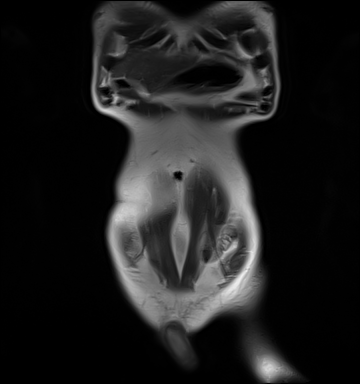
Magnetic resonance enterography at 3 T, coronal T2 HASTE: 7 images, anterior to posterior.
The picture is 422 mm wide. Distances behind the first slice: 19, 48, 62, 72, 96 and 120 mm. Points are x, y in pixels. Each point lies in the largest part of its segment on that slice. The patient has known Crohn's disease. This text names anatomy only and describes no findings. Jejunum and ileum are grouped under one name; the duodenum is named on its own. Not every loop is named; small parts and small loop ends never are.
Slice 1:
Stomach (214, 74).
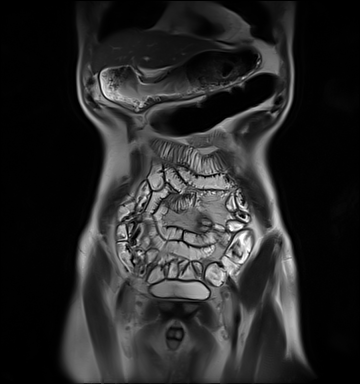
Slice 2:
Stomach (212, 69), jejunum/ileum (231, 228), transverse colon (182, 120), sigmoid colon (215, 273).
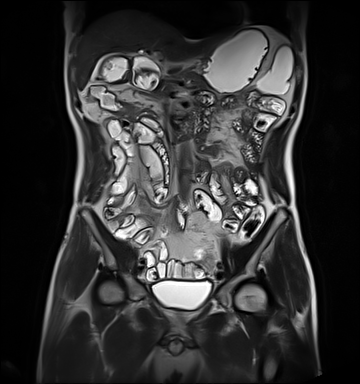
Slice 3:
Stomach (233, 65), duodenum (146, 73), jejunum/ileum (120, 234), transverse colon (276, 81), descending colon (258, 215), sigmoid colon (201, 199).
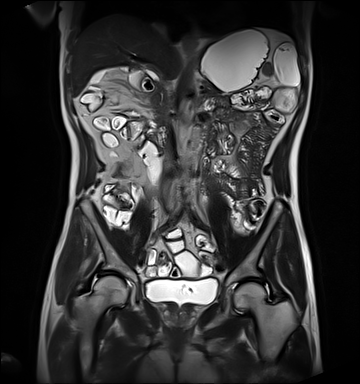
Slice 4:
Stomach (231, 63), duodenum (145, 81), jejunum/ileum (237, 215), transverse colon (285, 58), descending colon (284, 99), sigmoid colon (189, 265).
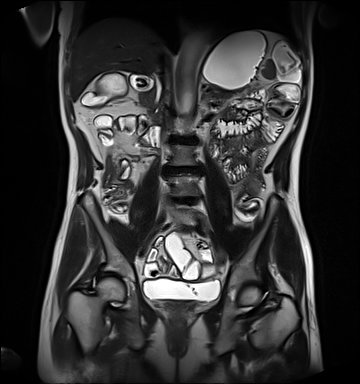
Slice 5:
Stomach (232, 63), duodenum (140, 83), jejunum/ileum (222, 124), cecum (107, 178), ascending colon (115, 84), transverse colon (93, 99), descending colon (286, 95), sigmoid colon (191, 270).
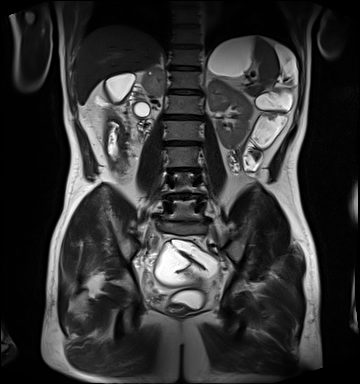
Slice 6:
Stomach (233, 58), duodenum (144, 125), jejunum/ileum (233, 159), ascending colon (116, 88), transverse colon (99, 101), descending colon (274, 105), sigmoid colon (203, 265), rectum (170, 271).
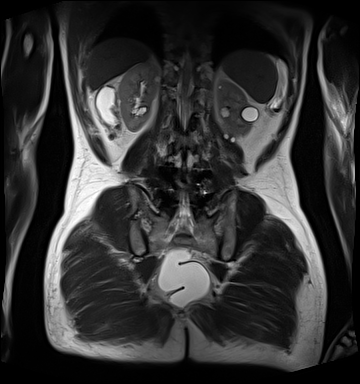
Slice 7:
Ascending colon (105, 103), descending colon (275, 106), rectum (185, 281).
In order along the tract: stomach on slices 1, 2, 3, 4, 5 and 6; duodenum on slices 3, 4, 5 and 6; jejunum/ileum on slices 2, 3, 4, 5 and 6; cecum on slice 5; ascending colon on slices 5, 6 and 7; transverse colon on slices 2, 3, 4, 5 and 6; descending colon on slices 3, 4, 5, 6 and 7; sigmoid colon on slices 2, 3, 4, 5 and 6; rectum on slices 6 and 7.